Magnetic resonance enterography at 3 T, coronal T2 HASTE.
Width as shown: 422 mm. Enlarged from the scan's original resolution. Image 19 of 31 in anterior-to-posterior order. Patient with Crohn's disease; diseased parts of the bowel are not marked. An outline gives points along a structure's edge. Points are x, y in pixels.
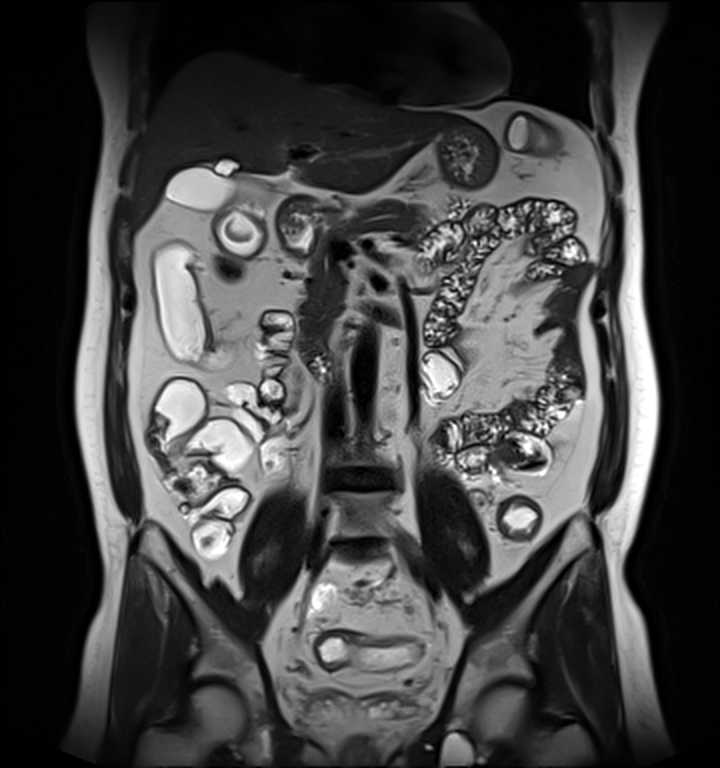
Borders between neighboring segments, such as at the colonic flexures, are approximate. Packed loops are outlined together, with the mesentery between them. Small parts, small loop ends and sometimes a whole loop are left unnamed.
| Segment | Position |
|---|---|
| stomach | outline (294, 194) (313, 196) (317, 202) (315, 213) (308, 215) (299, 225) (276, 223) (274, 218) (278, 206); outline (456, 114) (487, 128) (499, 146) (499, 167) (485, 187) (462, 189) (450, 185) (440, 173) (436, 142) |
| duodenum | outline (312, 214) (315, 214) (317, 228) (315, 247) (305, 259) (296, 259) (282, 249) (276, 235) (276, 224) (299, 226); outline (302, 332) (312, 340) (325, 342) (335, 356) (333, 377) (327, 383) (316, 379) (300, 359) (296, 340); outline (420, 236) (429, 240) (439, 252) (437, 263) (427, 277) (420, 277) (416, 271) (414, 256) |
| small intestine | outline (266, 310) (285, 310) (293, 316) (289, 363) (281, 379) (287, 388) (287, 399) (297, 402) (297, 409) (285, 422) (285, 467) (275, 475) (266, 475) (254, 455) (233, 474) (251, 492) (251, 503) (235, 520) (227, 553) (219, 559) (204, 559) (192, 545) (192, 526) (186, 516) (203, 506) (232, 478) (203, 453) (186, 453) (184, 448) (186, 440) (206, 420) (227, 416) (232, 411) (224, 395) (230, 382) (258, 383) (262, 368) (252, 350) (260, 337) (258, 320); outline (318, 582) (333, 582) (337, 593) (315, 617) (306, 617) (308, 594); outline (454, 196) (496, 206) (524, 196) (567, 202) (577, 212) (575, 233) (587, 248) (591, 266) (573, 322) (585, 370) (585, 399) (549, 434) (553, 446) (551, 469) (543, 477) (508, 471) (507, 479) (489, 495) (468, 491) (453, 469) (436, 463) (430, 436) (444, 418) (466, 410) (497, 412) (514, 398) (527, 398) (544, 383) (560, 332) (552, 329) (536, 335) (534, 330) (544, 317) (542, 302) (556, 282) (538, 283) (516, 293) (512, 288) (530, 258) (524, 253) (523, 237) (506, 239) (483, 262) (475, 289) (459, 316) (463, 330) (459, 347) (469, 360) (467, 373) (453, 395) (430, 405) (420, 391) (420, 360) (426, 351) (422, 322) (448, 266) (442, 265) (446, 256) (422, 237) (422, 230) (436, 217) (436, 210) |
| cecum | outline (178, 454) (203, 454) (223, 478) (219, 487) (199, 507) (192, 507) (189, 501) (168, 491) (160, 481) (162, 472) (158, 458) |
| ascending colon | outline (170, 376) (195, 378) (207, 390) (209, 413) (185, 440) (181, 453) (154, 457) (146, 441) (148, 416) (158, 388); outline (240, 200) (251, 200) (263, 208) (267, 243) (255, 257) (243, 262) (243, 273) (237, 281) (224, 281) (214, 269) (214, 258) (222, 250) (212, 235) (212, 218) (222, 206) |
| transverse colon | outline (170, 240) (183, 240) (195, 250) (193, 271) (213, 339) (231, 354) (223, 367) (206, 369) (178, 361) (162, 341) (150, 260) (154, 250); outline (516, 110) (533, 112) (547, 122) (543, 137) (531, 155) (514, 153) (504, 145) (502, 132) (506, 120) |
| descending colon | outline (548, 124) (559, 132) (561, 147) (551, 157) (536, 157) (532, 152) (544, 137) |
| sigmoid colon | outline (332, 628) (347, 628) (372, 638) (413, 636) (425, 644) (425, 653) (413, 665) (397, 671) (374, 673) (352, 665) (328, 673) (318, 665) (312, 644) (322, 630); outline (518, 494) (537, 502) (543, 514) (539, 531) (529, 541) (506, 539) (496, 527) (498, 504) |
| rectum | outline (354, 734) (371, 738) (379, 754) (377, 767) (346, 767) (340, 761) (342, 744) |